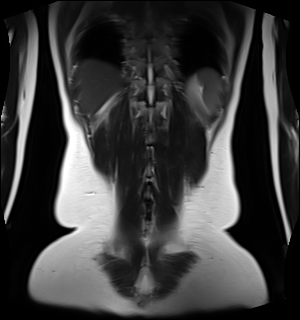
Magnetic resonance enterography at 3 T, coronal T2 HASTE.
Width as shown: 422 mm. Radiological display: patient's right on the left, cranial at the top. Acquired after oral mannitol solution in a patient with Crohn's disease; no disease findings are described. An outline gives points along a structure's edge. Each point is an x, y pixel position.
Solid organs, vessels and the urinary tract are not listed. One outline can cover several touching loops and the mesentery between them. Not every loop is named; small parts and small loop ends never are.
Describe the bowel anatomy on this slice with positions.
This image shows no part of the stomach, small intestine, colon or rectum.